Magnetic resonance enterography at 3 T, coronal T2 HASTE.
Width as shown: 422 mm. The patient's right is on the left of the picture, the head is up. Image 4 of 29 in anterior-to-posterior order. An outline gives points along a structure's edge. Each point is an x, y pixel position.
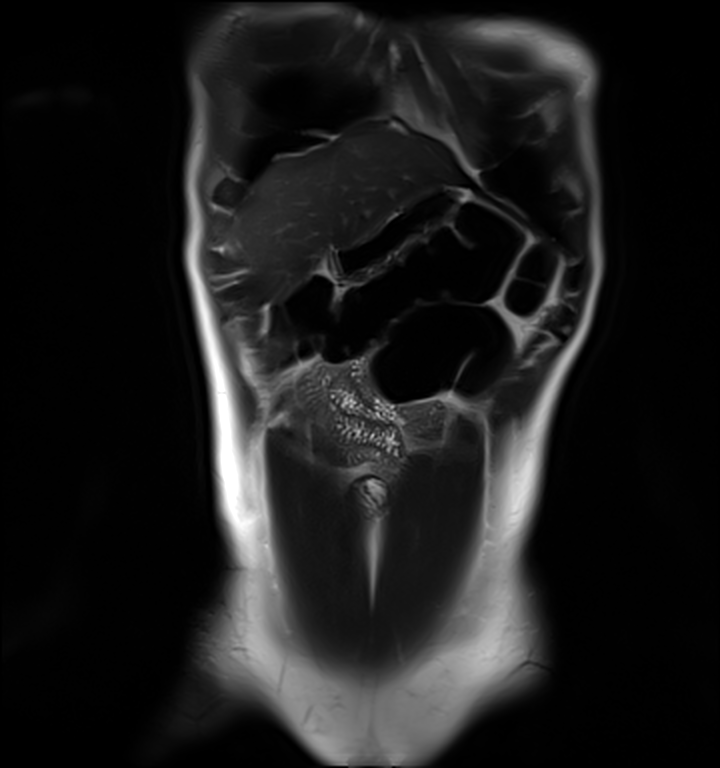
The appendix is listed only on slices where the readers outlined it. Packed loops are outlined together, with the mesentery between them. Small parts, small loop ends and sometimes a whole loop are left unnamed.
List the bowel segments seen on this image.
This slice shows the stomach, the small intestine on both sides, the transverse colon on both sides, the descending colon on the left side and the sigmoid colon.
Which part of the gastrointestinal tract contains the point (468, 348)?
Sigmoid colon.
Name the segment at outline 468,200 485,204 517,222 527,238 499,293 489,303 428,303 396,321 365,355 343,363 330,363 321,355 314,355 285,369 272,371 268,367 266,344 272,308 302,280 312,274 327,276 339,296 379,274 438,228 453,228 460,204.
Transverse colon.
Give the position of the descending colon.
Outline 536,244 555,254 557,267 543,305 531,317 520,317 504,307 504,294 520,256.
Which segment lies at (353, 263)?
Stomach.
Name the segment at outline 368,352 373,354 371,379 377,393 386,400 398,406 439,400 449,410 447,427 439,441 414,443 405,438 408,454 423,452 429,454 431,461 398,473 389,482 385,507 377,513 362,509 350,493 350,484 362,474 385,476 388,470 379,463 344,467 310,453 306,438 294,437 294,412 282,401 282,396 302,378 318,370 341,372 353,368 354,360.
Small intestine.